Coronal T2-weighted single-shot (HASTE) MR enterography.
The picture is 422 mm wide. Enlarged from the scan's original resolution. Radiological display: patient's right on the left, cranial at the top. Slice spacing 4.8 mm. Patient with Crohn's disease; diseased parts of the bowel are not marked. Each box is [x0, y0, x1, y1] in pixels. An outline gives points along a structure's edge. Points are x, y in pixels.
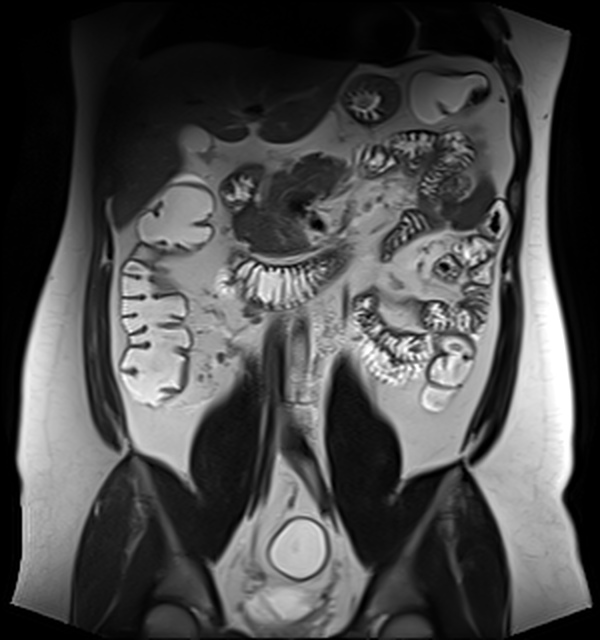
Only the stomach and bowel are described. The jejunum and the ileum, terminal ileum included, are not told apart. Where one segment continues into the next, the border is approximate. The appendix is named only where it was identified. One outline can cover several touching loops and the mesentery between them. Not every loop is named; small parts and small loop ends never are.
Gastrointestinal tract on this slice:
- Stomach: outline 246,164 255,164 256,166 259,166 261,168 261,175 259,177 252,177 247,173 236,171 238,168 241,168; box [340, 72, 401, 127]
- Duodenum: box [218, 172, 259, 209]; box [226, 244, 349, 311]
- Small bowel: box [214, 270, 233, 295]; outline 448,126 459,128 469,136 477,150 475,169 491,178 497,197 507,204 509,210 509,225 493,260 489,311 475,337 461,331 438,333 433,340 435,353 423,371 403,385 386,385 376,381 360,359 350,323 352,298 368,288 377,288 377,309 388,326 396,330 423,332 416,312 406,307 404,300 443,300 453,304 462,299 460,286 464,278 446,283 432,275 432,264 466,232 446,227 424,233 400,247 389,261 382,261 378,251 380,242 398,223 400,214 416,205 418,180 399,169 373,179 362,177 354,163 354,150 362,144 381,144 400,130 441,130
- Ascending colon: box [118, 178, 215, 407]
- Transverse colon: box [406, 68, 493, 125]
- Descending colon: box [420, 332, 475, 413]
- Sigmoid colon: box [266, 516, 331, 581]